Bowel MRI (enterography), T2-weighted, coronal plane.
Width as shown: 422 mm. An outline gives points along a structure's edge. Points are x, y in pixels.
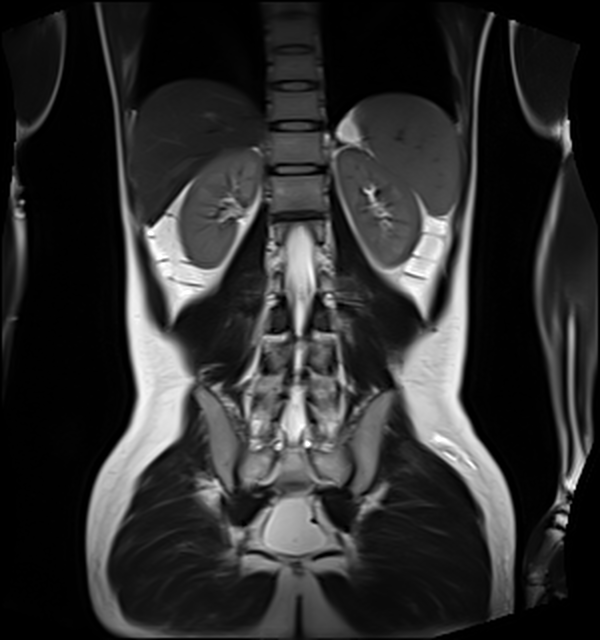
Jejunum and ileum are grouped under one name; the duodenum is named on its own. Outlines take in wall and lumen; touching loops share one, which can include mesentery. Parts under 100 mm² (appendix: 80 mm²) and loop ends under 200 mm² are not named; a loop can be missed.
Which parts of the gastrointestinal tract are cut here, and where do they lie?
This slice shows the stomach to the left of the midline, the ascending colon to the right of the midline, the descending colon to the left of the midline and the rectum.
The stomach lies at outline (352, 108) (355, 108) (355, 119) (363, 134) (361, 145) (346, 145) (334, 135) (338, 122).
The ascending colon lies at outline (166, 212) (175, 216) (183, 251) (199, 268) (203, 278) (203, 291) (191, 299) (180, 299) (166, 285) (148, 245) (148, 228).
The descending colon occupies outline (426, 218) (437, 218) (445, 222) (445, 245) (441, 263) (431, 285) (421, 299) (414, 299) (400, 287) (400, 274) (404, 262) (420, 239).
Rectum: outline (284, 496) (305, 498) (313, 506) (317, 521) (329, 536) (323, 553) (284, 557) (270, 553) (262, 545) (260, 526) (274, 502).